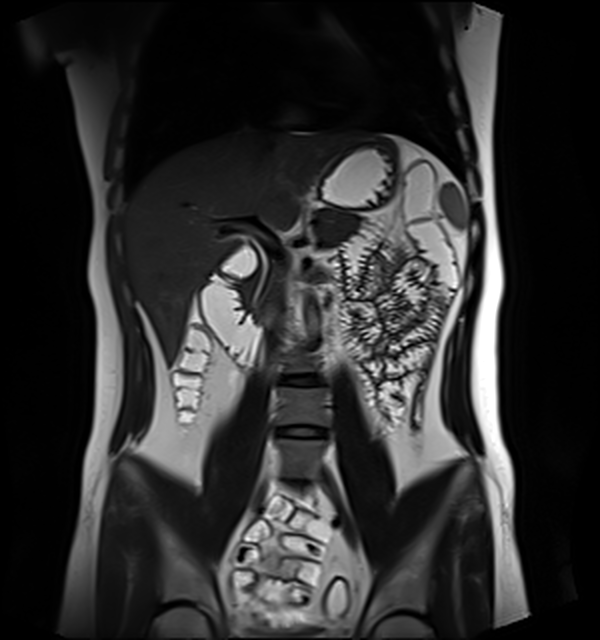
MR enterography, coronal T2-weighted HASTE.
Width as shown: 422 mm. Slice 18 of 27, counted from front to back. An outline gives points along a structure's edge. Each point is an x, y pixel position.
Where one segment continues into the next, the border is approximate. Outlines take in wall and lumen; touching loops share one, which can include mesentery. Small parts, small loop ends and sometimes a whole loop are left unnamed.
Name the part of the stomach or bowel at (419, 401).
Descending colon.
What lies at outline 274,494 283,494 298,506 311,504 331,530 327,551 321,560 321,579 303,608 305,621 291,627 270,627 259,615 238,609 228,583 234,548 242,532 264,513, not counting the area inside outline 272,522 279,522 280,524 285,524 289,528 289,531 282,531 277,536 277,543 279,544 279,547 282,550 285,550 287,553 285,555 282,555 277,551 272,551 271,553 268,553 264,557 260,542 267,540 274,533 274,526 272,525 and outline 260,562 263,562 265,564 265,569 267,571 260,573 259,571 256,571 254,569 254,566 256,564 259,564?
Small intestine.
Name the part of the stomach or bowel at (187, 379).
Ascending colon.
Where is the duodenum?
Outline 242,242 251,242 261,256 259,271 251,279 235,284 245,307 263,326 259,365 253,369 238,367 226,355 204,325 196,301 198,290 218,267 218,262; outline 340,246 341,279 334,279 330,273 330,262 336,257 336,250.
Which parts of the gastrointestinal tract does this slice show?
Seen on this image: the stomach, the duodenum on both sides of the midline, the small intestine on both sides of the midline, the ascending colon on the patient's right, the descending colon on the patient's left and the sigmoid colon on the patient's left.